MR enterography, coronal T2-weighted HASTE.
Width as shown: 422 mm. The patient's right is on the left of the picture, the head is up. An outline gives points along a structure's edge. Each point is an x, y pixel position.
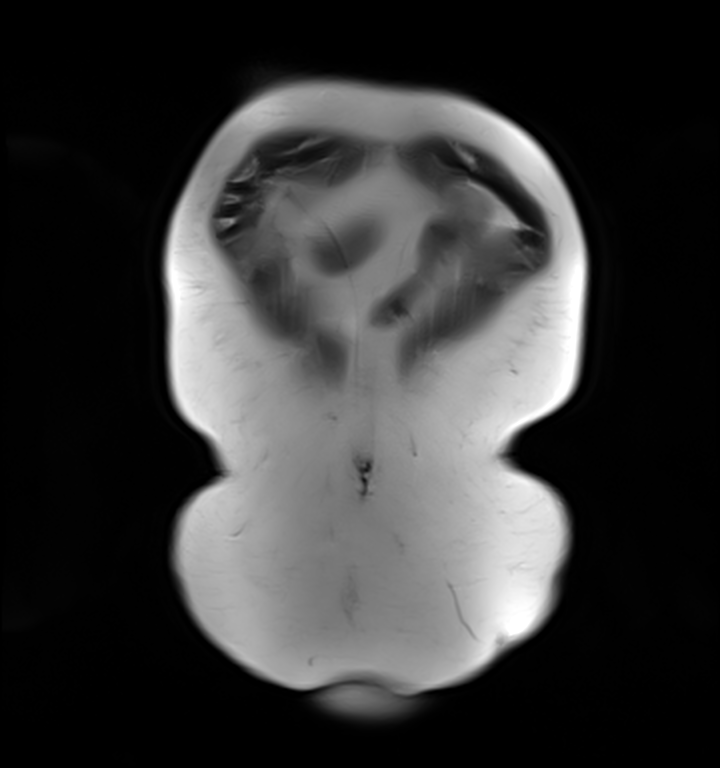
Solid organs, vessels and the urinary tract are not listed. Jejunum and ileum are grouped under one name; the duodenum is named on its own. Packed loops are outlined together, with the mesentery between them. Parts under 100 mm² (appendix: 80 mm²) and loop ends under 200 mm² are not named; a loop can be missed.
The stomach lies at outline (356, 222) (371, 222) (377, 228) (377, 239) (365, 259) (343, 273) (324, 273) (314, 263) (310, 246) (318, 240) (341, 236).